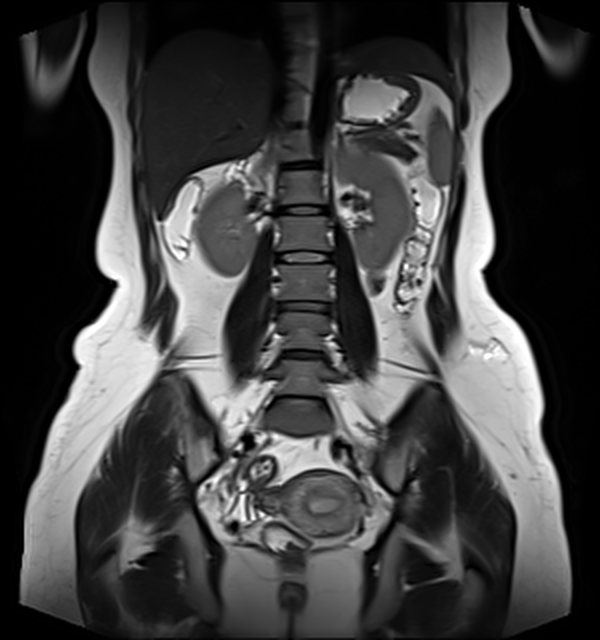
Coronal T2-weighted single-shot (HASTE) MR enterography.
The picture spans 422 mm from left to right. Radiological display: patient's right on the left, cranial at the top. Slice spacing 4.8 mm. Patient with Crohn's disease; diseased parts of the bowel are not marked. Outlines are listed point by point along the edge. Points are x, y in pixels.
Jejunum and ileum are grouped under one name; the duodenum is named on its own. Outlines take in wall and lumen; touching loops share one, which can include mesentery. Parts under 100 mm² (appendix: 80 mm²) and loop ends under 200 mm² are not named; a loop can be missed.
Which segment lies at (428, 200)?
Descending colon.
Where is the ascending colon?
Outline 176,204 195,208 189,240 189,259 185,263 178,263 166,251 162,241 162,224.
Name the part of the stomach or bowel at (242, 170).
Duodenum.
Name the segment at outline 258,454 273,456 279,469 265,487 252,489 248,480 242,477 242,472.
Sigmoid colon.
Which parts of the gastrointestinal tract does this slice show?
This slice shows the stomach on the left side, the duodenum on the right side, the small intestine on the right side, the ascending colon on the right side, the transverse colon on the right side, the descending colon on the left side, the sigmoid colon and the rectum.